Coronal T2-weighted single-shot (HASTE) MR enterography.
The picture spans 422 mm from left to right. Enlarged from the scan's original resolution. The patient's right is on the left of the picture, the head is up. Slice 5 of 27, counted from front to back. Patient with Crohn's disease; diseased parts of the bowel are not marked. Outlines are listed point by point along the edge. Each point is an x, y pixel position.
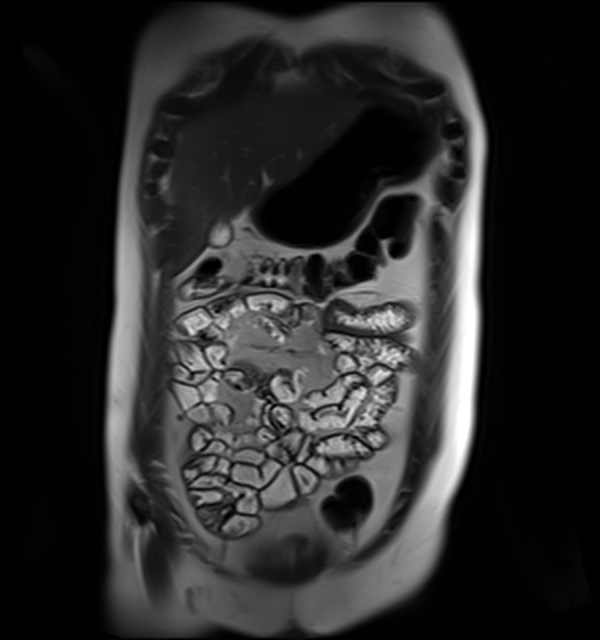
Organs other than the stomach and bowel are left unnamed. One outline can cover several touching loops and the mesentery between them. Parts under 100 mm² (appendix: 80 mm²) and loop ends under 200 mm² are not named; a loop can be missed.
This slice shows the stomach, the small intestine on both sides of the midline, the transverse colon on both sides of the midline and the sigmoid colon on the patient's left.
{"stomach": "outline (378, 100) (407, 100) (433, 120) (435, 151) (423, 173) (411, 183) (384, 187) (373, 198) (353, 231) (331, 245) (304, 249) (266, 239) (250, 219) (252, 208) (264, 192) (295, 178) (338, 137) (358, 110)", "small intestine": "outline (262, 290) (279, 292) (294, 302) (309, 302) (320, 308) (334, 298) (341, 298) (356, 308) (405, 300) (415, 308) (415, 321) (405, 332) (407, 345) (415, 350) (415, 359) (409, 367) (395, 372) (397, 399) (379, 422) (389, 434) (387, 447) (335, 479) (322, 479) (319, 487) (293, 509) (260, 511) (261, 525) (257, 531) (239, 539) (224, 539) (204, 529) (198, 521) (180, 477) (180, 466) (192, 455) (186, 445) (192, 422) (182, 413) (168, 389) (174, 359) (172, 346) (178, 337) (174, 320) (180, 312) (205, 304) (212, 299) (210, 296) (215, 298) (214, 294) (225, 296), excluding the area inside outline (246, 314) (253, 314) (253, 323) (263, 328) (278, 344) (283, 344) (300, 324) (313, 326) (321, 340) (317, 351) (320, 354) (327, 354) (328, 350) (335, 352) (331, 364) (335, 374) (333, 381) (321, 389) (306, 391) (306, 370) (303, 367) (280, 367) (264, 373) (253, 365) (232, 361) (228, 357) (230, 346) (226, 343) (226, 330) (234, 320) and outline (222, 382) (238, 392) (245, 392) (253, 396) (249, 413) (243, 418) (241, 427) (237, 431) (232, 427) (236, 415) (234, 408) (229, 403) (220, 401) (220, 384)", "transverse colon": "outline (402, 192) (417, 192) (423, 198) (423, 209) (415, 224) (413, 247) (403, 259) (386, 257) (385, 263) (377, 268) (377, 275) (369, 281) (340, 289) (325, 301) (296, 297) (289, 291) (271, 287) (224, 289) (191, 301) (184, 301) (178, 295) (180, 282) (190, 275) (204, 256) (210, 254) (246, 258) (267, 256) (277, 260) (317, 252) (328, 260) (341, 258) (372, 217) (378, 202) (390, 194)", "sigmoid colon": "outline (346, 476) (363, 476) (371, 484) (373, 507) (365, 521) (355, 529) (334, 531) (320, 513) (320, 502)"}